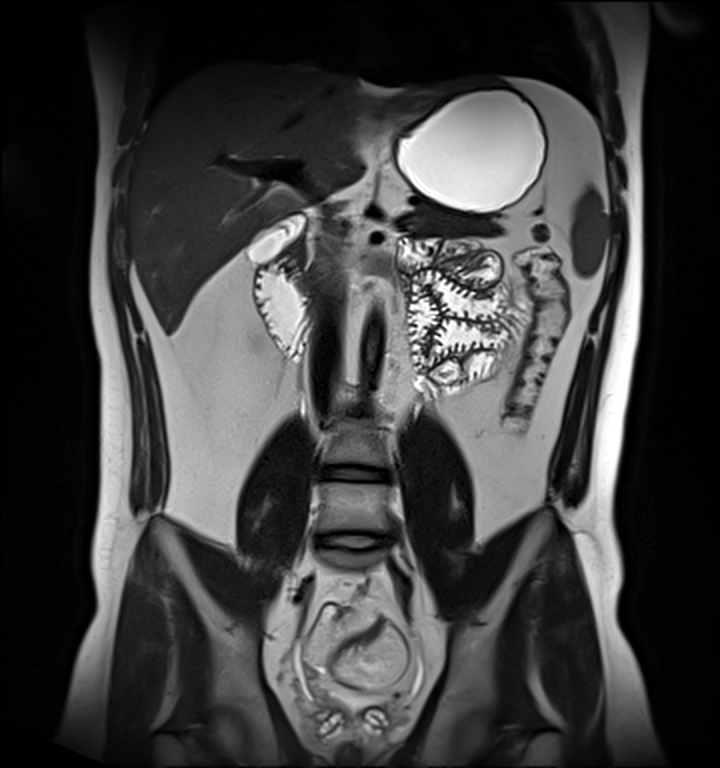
Magnetic resonance enterography at 3 T, coronal T2 HASTE.
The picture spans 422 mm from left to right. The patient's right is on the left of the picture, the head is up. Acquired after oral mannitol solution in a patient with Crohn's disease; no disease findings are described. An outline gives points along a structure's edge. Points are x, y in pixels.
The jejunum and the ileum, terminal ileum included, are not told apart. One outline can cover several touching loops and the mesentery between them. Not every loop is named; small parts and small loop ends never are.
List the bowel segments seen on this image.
The slice passes through the stomach on the left side, the duodenum on both sides, the small intestine on the left side, the descending colon on the left side, the sigmoid colon and the rectum.
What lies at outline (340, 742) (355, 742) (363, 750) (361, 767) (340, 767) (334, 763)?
Rectum.
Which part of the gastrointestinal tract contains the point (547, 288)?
Descending colon.
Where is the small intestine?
Outline (446, 238) (473, 238) (479, 244) (478, 250) (499, 252) (505, 260) (505, 279) (511, 286) (509, 303) (516, 303) (518, 292) (525, 294) (531, 319) (519, 343) (515, 347) (505, 346) (503, 363) (493, 379) (468, 387) (455, 397) (424, 401) (412, 385) (416, 370) (414, 352) (404, 329) (406, 294) (400, 274) (411, 278) (429, 270).
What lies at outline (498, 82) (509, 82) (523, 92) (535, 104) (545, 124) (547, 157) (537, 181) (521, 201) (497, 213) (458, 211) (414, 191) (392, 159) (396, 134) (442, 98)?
Stomach.